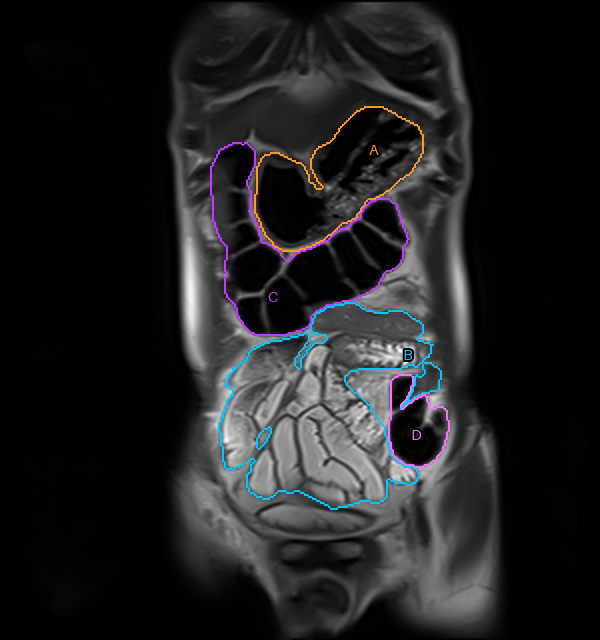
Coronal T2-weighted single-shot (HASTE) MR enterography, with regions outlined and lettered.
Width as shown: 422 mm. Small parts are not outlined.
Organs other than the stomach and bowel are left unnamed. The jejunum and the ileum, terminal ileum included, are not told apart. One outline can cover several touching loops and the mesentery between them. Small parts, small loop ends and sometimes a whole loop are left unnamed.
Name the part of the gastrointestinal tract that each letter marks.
A: stomach
B: small intestine
C: transverse colon
D: sigmoid colon